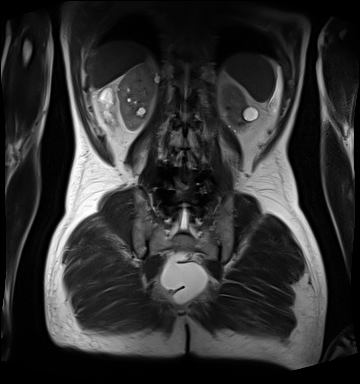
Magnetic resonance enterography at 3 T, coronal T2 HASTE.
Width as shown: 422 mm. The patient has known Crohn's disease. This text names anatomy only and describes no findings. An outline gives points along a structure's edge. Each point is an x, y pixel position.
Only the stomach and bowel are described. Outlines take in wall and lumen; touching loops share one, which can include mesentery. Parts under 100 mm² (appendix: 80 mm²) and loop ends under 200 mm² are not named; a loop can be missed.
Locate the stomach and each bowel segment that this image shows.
This slice shows the ascending colon to the right of the midline, the descending colon to the left of the midline and the rectum.
Ascending colon: outline 108,86 112,88 114,94 114,103 112,105 113,114 118,120 118,125 115,128 112,128 105,121 102,114 102,108 98,101 99,92.
Descending colon: outline 276,65 280,65 282,68 282,93 281,100 278,102 278,110 276,112 270,112 267,110 267,105 272,100 271,97 275,92 274,76 276,72 273,68.
The rectum occupies outline 178,252 186,253 189,259 200,264 209,276 209,284 206,289 200,295 184,304 174,302 171,294 159,283 159,274 163,264 170,255.